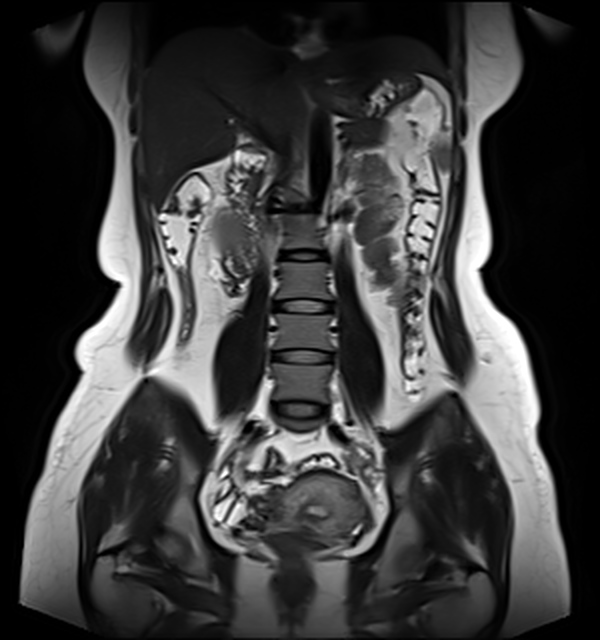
Bowel MRI (enterography), T2-weighted, coronal plane.
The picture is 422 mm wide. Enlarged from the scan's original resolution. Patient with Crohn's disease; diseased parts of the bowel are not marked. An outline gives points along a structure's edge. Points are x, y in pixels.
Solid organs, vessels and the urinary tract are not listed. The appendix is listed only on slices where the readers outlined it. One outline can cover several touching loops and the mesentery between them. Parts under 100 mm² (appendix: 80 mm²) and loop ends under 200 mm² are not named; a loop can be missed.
This slice shows the stomach, the duodenum, the jejunum/ileum on both sides, the ascending colon on the right side, the transverse colon on both sides, the descending colon on the left side and the sigmoid colon.
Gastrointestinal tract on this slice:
- Stomach: outline 370,70 409,72 416,78 421,78 423,85 407,103 394,107 389,115 375,121 350,121 336,117 314,99 314,90 318,86 337,86 352,76
- Duodenum: outline 240,144 255,144 263,148 267,156 267,163 261,169 247,174 249,205 251,215 257,218 259,240 253,267 246,263 246,224 240,221 235,211 228,211 226,207 224,174 230,167 230,152
- Jejunum/ileum: outline 212,258 217,258 220,262 229,258 239,268 239,275 245,280 245,289 237,297 232,297 219,281 208,275 206,266; outline 232,454 235,454 235,461 231,479 239,482 243,497 249,502 251,517 242,517 235,527 216,527 210,523 212,512 208,507 208,496 217,494 222,487 222,480 218,477 220,468 226,456; outline 362,154 379,156 391,175 399,180 399,185 391,191 401,196 403,211 397,225 383,236 393,238 399,244 399,251 393,256 399,260 395,267 407,274 399,307 392,307 386,301 389,285 379,291 372,289 372,276 362,259 356,237 356,218 366,206 356,199 356,188 364,184 356,181 352,172 358,167 356,160
- Ascending colon: outline 162,212 188,218 203,216 203,223 197,228 195,249 191,256 191,273 197,286 197,317 191,343 181,351 176,349 176,328 182,294 178,289 176,272 168,263 168,254 162,247 162,234 158,229 158,218
- Transverse colon: outline 192,172 199,172 207,180 213,197 193,217 172,215 168,211 170,200 180,182; outline 422,90 427,90 437,100 437,103 435,105 410,105
- Descending colon: outline 410,106 445,106 447,113 445,125 427,142 429,157 437,168 443,192 443,209 429,256 429,271 425,276 423,325 419,330 427,342 429,365 421,375 404,377 400,371 398,310 408,277 402,238 412,192 408,174 398,165 398,160 402,148 412,137 410,128 404,123 404,112
- Sigmoid colon: outline 270,446 277,448 285,456 288,466 314,452 329,452 335,456 341,467 310,469 307,473 294,471 268,479 262,473 262,464 264,452; outline 422,374 427,376 423,397 417,401 408,399 402,389 402,380